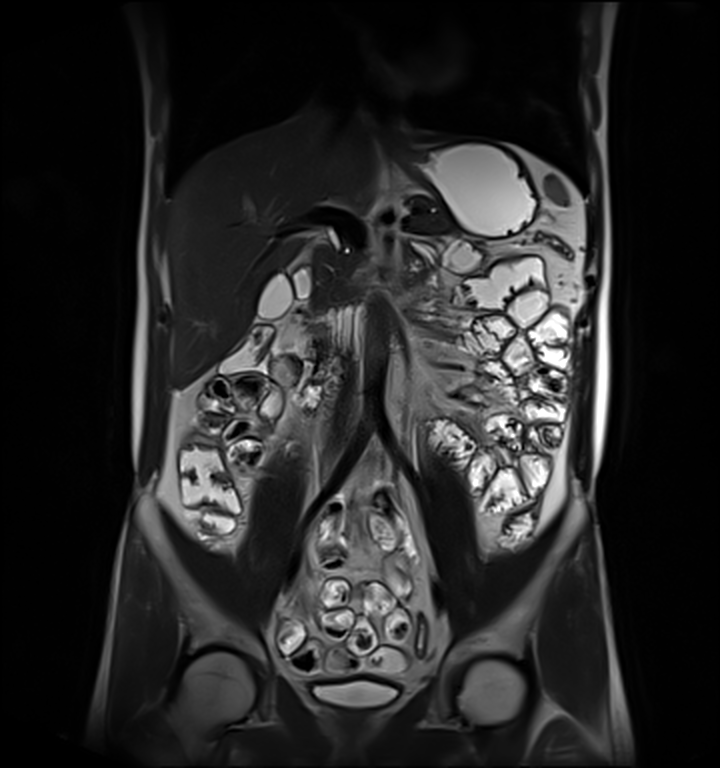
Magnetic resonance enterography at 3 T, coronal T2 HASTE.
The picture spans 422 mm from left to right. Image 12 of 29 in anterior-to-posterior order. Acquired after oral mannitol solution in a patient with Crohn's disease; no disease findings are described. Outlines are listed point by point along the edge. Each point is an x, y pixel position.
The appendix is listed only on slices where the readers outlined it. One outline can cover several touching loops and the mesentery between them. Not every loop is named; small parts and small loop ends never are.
The slice passes through the stomach on the patient's left, the duodenum on both sides of the midline, the small intestine (jejunum and ileum) on both sides of the midline, the cecum on the patient's right, the ascending colon on the patient's right, the transverse colon on both sides of the midline, the descending colon on the patient's left and the sigmoid colon on the patient's left.
The stomach lies at outline 460,140 487,140 507,146 527,166 539,196 539,213 521,233 495,241 468,235 456,225 444,204 416,181 412,166 430,148.
The duodenum lies in 3 separate regions: outline 314,234 323,234 323,241 313,254 313,291 309,299 296,299 286,270 302,244; outline 348,302 363,306 359,335 347,355 324,357 314,343 310,320 330,306; outline 406,238 443,240 435,269 423,283 413,287 404,287 400,277 402,240.
Small intestine (jejunum and ileum), 6 separate parts: outline 288,350 300,358 341,356 343,371 337,393 315,411 300,409 288,397 281,417 265,438 265,463 240,473 228,467 220,440 198,425 196,396 216,372 224,376 237,376 246,370 267,374 268,356; outline 376,490 385,490 409,522 419,550 417,563 409,570 413,591 405,604 413,627 401,644 409,665 393,677 367,665 349,671 335,667 302,671 280,655 276,647 278,624 284,618 297,618 310,636 321,640 326,648 333,648 334,640 316,625 314,617 322,582 328,576 343,576 354,586 362,580 384,579 386,556 368,531 368,514, excluding the area inside outline 374,616 381,620 381,631 378,631 378,628 374,625 374,620 372,619; outline 336,498 345,502 347,559 341,567 326,571 318,563 316,553 318,522 328,504; outline 430,296 435,300 437,313 433,319 428,321 418,317 414,313 414,308 422,300; outline 526,290 549,292 551,303 563,306 569,314 571,375 567,417 561,445 551,454 549,483 529,505 507,515 486,515 478,511 464,474 428,445 424,424 438,416 473,424 482,415 474,401 480,393 474,360 452,345 452,336 458,331 458,310 468,314 501,312; outline 452,240 475,242 483,248 483,267 477,273 462,279 440,265 444,248.
The cecum is seen at outline 180,498 199,498 206,506 237,522 233,533 221,538 221,547 214,549 198,539 198,528 188,517.
Ascending colon, 2 separate parts: outline 190,430 201,430 221,444 243,506 239,517 224,515 199,497 180,497 176,450; outline 250,334 258,342 273,340 267,356 267,373 249,369 237,375 220,373 220,362 239,352 252,339.
The transverse colon appears in 3 parts: outline 254,324 271,324 275,326 277,330 275,339 258,341 256,336 250,333; outline 508,254 539,254 545,260 545,289 530,287 510,299 501,311 468,313 460,309 454,303 454,288 464,278 481,274 496,258; outline 536,230 559,236 569,244 575,257 566,261 553,249 532,243 532,236.
The descending colon occupies outline 544,488 539,517 531,535 525,543 509,551 502,549 498,538 504,520 512,512 529,506.
The sigmoid colon lies at outline 416,612 423,612 429,624 427,651 421,659 414,653.